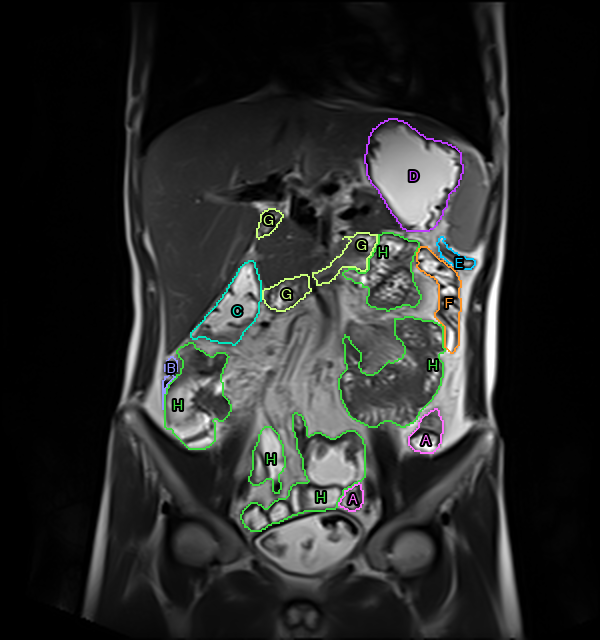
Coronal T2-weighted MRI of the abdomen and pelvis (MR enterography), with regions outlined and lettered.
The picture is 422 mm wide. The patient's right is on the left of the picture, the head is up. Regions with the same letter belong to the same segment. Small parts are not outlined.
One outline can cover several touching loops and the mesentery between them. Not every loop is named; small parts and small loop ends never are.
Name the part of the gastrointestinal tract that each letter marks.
A: sigmoid colon
B: cecum
C: ascending colon
D: stomach
E: descending colon
F: transverse colon
G: duodenum
H: jejunum/ileum